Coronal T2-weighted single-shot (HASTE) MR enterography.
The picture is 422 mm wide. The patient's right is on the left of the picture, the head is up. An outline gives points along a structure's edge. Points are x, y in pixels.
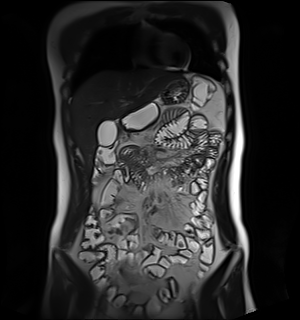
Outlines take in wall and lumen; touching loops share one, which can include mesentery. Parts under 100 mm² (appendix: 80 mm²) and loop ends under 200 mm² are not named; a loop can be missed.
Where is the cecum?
Outline (87, 228) (96, 231) (97, 238) (102, 234) (104, 236) (104, 240) (94, 246) (89, 246) (85, 249) (83, 249) (84, 247) (82, 245) (82, 239) (84, 238) (83, 234) (85, 229).
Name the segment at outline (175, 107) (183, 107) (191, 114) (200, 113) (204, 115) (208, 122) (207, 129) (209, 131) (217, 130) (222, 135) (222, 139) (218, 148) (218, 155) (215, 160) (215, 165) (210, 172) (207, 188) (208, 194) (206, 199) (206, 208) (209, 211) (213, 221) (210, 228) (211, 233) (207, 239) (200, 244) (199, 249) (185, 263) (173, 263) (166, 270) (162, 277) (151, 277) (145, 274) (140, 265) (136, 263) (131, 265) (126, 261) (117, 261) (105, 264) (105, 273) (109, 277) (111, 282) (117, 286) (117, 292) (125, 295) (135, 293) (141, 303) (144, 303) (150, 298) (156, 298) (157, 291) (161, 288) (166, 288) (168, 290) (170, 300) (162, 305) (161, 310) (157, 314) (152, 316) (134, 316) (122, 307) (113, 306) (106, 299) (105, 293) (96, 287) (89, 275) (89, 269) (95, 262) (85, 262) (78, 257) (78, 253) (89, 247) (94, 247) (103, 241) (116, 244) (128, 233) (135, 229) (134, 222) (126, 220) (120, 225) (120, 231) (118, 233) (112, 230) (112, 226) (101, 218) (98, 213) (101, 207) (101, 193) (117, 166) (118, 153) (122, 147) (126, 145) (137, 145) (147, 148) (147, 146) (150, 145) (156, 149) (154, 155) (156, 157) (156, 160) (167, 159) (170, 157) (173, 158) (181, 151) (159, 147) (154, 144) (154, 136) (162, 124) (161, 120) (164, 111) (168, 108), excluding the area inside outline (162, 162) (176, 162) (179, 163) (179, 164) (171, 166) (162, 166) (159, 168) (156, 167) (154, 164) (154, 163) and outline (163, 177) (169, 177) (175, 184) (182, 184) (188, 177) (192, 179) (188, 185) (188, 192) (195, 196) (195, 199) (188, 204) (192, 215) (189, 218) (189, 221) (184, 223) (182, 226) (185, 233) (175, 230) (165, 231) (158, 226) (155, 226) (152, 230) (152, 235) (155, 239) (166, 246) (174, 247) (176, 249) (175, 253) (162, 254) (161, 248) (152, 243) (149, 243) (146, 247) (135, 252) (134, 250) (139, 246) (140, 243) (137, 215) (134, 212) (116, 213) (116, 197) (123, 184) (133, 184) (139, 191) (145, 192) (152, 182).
Small intestine.
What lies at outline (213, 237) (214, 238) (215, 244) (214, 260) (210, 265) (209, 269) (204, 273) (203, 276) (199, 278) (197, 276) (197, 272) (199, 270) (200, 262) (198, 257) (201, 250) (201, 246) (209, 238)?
Sigmoid colon.
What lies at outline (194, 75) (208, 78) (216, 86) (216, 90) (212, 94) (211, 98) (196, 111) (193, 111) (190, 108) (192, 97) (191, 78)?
Transverse colon.
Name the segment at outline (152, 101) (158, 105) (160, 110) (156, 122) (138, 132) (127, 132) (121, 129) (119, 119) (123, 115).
Stomach.
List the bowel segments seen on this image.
The slice passes through the stomach on both sides of the midline, the small intestine on both sides of the midline, the cecum to the right of the midline, the ascending colon to the right of the midline, the transverse colon to the left of the midline and the sigmoid colon to the left of the midline.